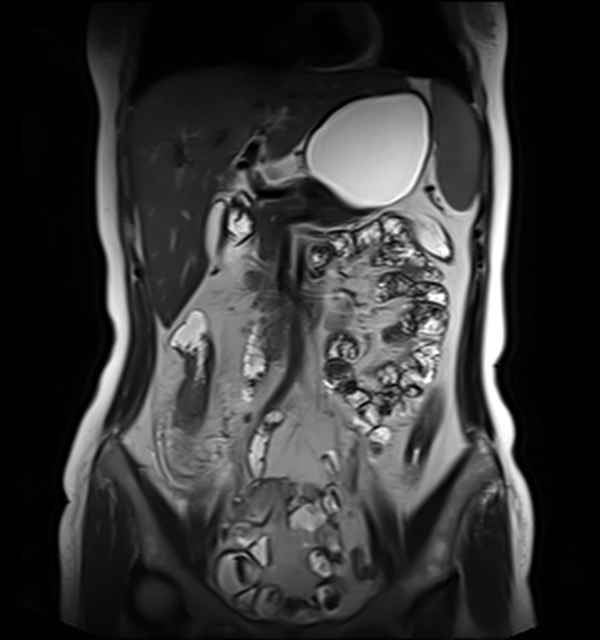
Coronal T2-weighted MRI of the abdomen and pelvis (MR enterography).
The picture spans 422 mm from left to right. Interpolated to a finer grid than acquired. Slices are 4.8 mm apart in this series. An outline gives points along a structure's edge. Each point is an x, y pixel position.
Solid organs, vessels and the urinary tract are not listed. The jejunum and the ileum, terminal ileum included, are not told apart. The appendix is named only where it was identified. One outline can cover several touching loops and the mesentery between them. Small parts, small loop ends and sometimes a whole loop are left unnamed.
The slice passes through the stomach on both sides of the midline, the duodenum, the jejunum/ileum on both sides of the midline, the ascending colon to the right of the midline, the transverse colon on both sides of the midline, the descending colon to the left of the midline and the sigmoid colon to the left of the midline.
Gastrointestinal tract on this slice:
- Stomach: outline 232,200 245,204 255,220 255,233 249,238 249,261 239,269 226,269 218,257 220,222 226,204; outline 394,90 415,90 425,98 431,110 431,153 409,195 379,209 358,211 344,205 308,175 300,152 312,128 336,106 352,98
- Duodenum: outline 284,316 287,318 283,324 287,330 287,355 283,359 278,357 270,361 264,349 268,338 262,330; outline 330,232 329,245 333,250 333,257 323,268 323,309 315,327 308,331 304,327 308,312 302,303 306,248 321,242
- Jejunum/ileum: outline 270,410 279,410 283,421 271,434 263,477 285,478 298,488 306,484 323,488 335,482 341,502 335,521 343,544 343,563 335,566 335,575 343,582 345,591 335,611 301,625 240,611 227,593 212,585 216,552 237,546 236,534 248,538 260,534 269,536 271,565 259,572 258,584 275,584 284,596 307,598 320,581 306,565 306,554 316,545 313,533 280,529 273,523 230,521 238,498 252,481 246,467 248,440; outline 252,326 259,326 269,369 255,388 255,399 244,401 240,397 240,392 246,389 246,380 242,375 242,352 248,330; outline 384,212 395,212 409,218 415,243 443,272 443,285 449,294 449,323 435,377 425,388 421,401 405,415 392,413 383,418 383,423 391,428 391,439 377,457 368,457 366,438 350,427 356,410 339,393 328,391 322,385 324,348 328,336 334,333 326,329 326,318 338,302 347,300 353,304 353,319 343,330 353,336 359,346 359,355 351,362 353,375 360,388 377,392 382,387 380,382 364,372 390,360 397,362 406,353 405,345 384,343 382,330 402,317 410,307 410,298 398,295 387,301 376,301 376,280 390,268 370,263 373,247 353,259 334,257 330,234 361,226; outline 328,450 339,452 339,467 335,471 330,471 322,461 322,456
- Ascending colon: outline 206,336 211,338 215,348 207,411 201,427 195,433 186,433 179,425 170,423 176,413 176,392 184,379 184,358 176,350 199,346
- Transverse colon: outline 192,308 205,312 209,335 199,345 174,349 168,343 168,338; outline 420,216 437,220 449,234 453,244 451,263 436,259 416,243 414,228
- Descending colon: outline 436,388 443,394 445,415 437,430 437,439 431,453 423,458 419,467 412,467 404,461 404,446 420,406 426,401 426,396
- Sigmoid colon: outline 354,546 359,546 363,552 365,569 361,575 352,573 348,561 348,552